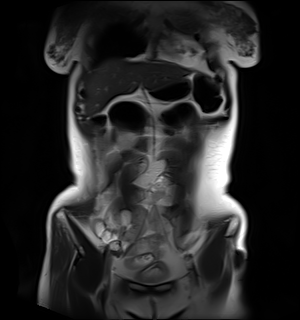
MR enterography, coronal T2-weighted HASTE.
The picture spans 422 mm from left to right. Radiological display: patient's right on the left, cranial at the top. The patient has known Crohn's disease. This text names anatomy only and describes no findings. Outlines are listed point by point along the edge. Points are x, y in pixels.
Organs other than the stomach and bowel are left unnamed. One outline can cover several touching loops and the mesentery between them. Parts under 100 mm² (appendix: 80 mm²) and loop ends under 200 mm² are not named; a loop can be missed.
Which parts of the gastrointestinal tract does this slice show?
The slice passes through the stomach, the jejunum/ileum on both sides of the midline and the transverse colon on both sides of the midline.
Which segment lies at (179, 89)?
Stomach.
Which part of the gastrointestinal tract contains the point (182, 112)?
Transverse colon.
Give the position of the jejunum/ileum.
Outline 124,150 131,150 147,160 147,166 131,181 133,184 145,190 144,198 134,205 142,207 146,211 144,219 146,222 146,231 142,236 150,234 161,234 163,236 163,243 158,248 157,256 153,264 147,264 139,268 127,268 125,266 125,260 135,257 135,254 127,253 123,256 115,256 110,251 108,246 96,236 93,231 96,220 103,220 104,212 107,207 116,198 119,197 118,180 122,168 113,172 111,170 111,165 117,155 117,152, excluding the area inside outline 128,161 130,161 129,162 129,163 128,164 124,164 125,163 126,163, outline 123,209 131,214 130,216 130,225 131,226 130,227 122,226 120,228 120,232 119,232 118,230 115,228 112,229 109,228 108,227 109,215 110,214 110,218 116,225 119,225 121,223 121,215 and outline 148,248 151,251 152,251 152,253 150,251 148,251; outline 141,138 144,138 146,140 145,151 141,151 135,148 135,146 139,142; outline 174,135 182,135 188,143 188,148 184,153 182,153 180,151 177,152 181,156 180,170 172,182 168,183 161,188 158,187 154,191 152,191 151,187 153,182 161,173 161,171 165,166 165,160 161,160 160,155 165,151 169,150 178,151 176,147 163,147 164,142.